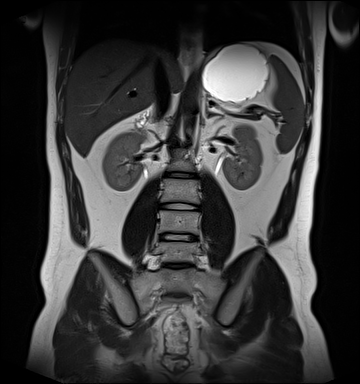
Coronal T2-weighted single-shot (HASTE) MR enterography.
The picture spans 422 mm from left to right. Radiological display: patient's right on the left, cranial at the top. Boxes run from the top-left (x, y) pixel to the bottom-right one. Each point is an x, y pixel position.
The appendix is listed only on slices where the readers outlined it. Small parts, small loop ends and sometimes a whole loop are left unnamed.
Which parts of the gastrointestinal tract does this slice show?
The slice passes through the stomach on the left side, the duodenum on the right side, the sigmoid colon and the rectum.
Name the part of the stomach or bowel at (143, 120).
Duodenum.
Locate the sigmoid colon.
Box (162, 310) to (187, 325).
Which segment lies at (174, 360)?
Rectum.
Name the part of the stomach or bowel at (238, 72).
Stomach.